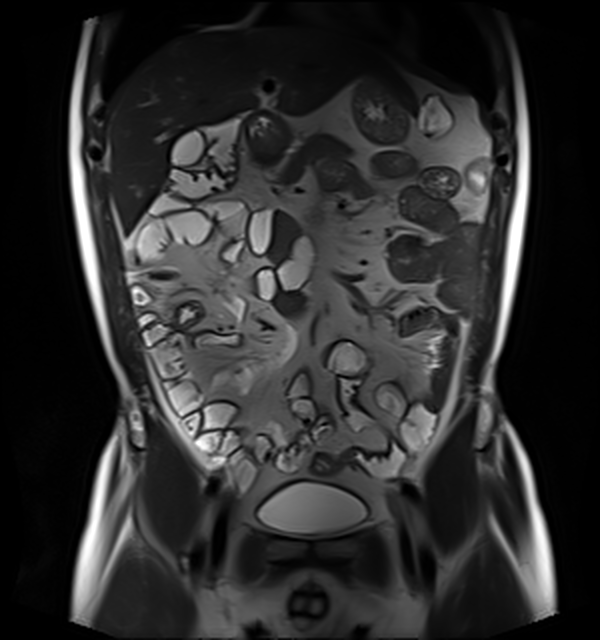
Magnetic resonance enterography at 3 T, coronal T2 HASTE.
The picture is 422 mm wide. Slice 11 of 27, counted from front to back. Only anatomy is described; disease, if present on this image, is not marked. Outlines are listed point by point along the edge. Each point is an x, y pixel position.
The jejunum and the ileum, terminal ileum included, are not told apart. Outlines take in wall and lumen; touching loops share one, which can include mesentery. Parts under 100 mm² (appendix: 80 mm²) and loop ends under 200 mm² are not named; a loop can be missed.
The slice passes through the stomach on both sides, the jejunum/ileum on both sides, the cecum on the right side, the ascending colon on the right side, the transverse colon on the left side, the descending colon on the left side and the sigmoid colon.
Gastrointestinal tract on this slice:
- Stomach: outline (258, 110) (269, 110) (276, 116) (283, 116) (293, 126) (291, 143) (281, 161) (265, 171) (252, 169) (244, 159) (246, 142) (242, 139) (240, 120); outline (364, 82) (379, 82) (403, 106) (409, 118) (409, 133) (401, 143) (378, 145) (358, 129) (352, 113) (352, 100) (356, 88)
- Jejunum/ileum: outline (204, 200) (241, 200) (250, 210) (279, 208) (299, 224) (302, 232) (311, 236) (315, 244) (315, 261) (311, 277) (303, 288) (307, 298) (303, 315) (286, 319) (271, 303) (254, 297) (252, 274) (262, 266) (273, 266) (274, 262) (267, 255) (256, 257) (244, 249) (235, 265) (226, 265) (218, 257) (222, 243) (219, 237) (212, 237) (197, 247) (170, 243) (163, 257) (153, 265) (134, 265) (132, 250) (136, 236) (150, 218) (189, 210); outline (186, 300) (199, 300) (205, 308) (205, 317) (194, 330) (217, 330) (233, 324) (243, 334) (241, 347) (186, 347) (183, 357) (193, 379) (208, 398) (229, 398) (241, 408) (233, 425) (247, 428) (250, 436) (265, 432) (272, 422) (281, 424) (290, 436) (302, 427) (290, 413) (284, 392) (300, 368) (309, 370) (313, 382) (311, 395) (322, 410) (327, 410) (335, 418) (337, 427) (313, 446) (299, 471) (282, 473) (271, 463) (264, 463) (255, 483) (247, 491) (240, 491) (227, 467) (212, 467) (208, 456) (194, 447) (180, 420) (170, 409) (146, 353) (146, 348) (159, 346) (172, 333) (172, 328) (164, 322) (168, 321) (172, 310); outline (248, 362) (257, 364) (259, 369) (247, 395) (236, 395) (231, 391) (210, 391) (210, 378) (218, 370) (231, 372); outline (232, 296) (241, 296) (247, 300) (247, 311) (241, 321) (236, 321) (226, 307) (226, 302); outline (284, 324) (289, 324) (295, 330) (297, 347) (295, 353) (285, 363) (280, 363) (282, 350) (286, 347) (286, 326); outline (332, 162) (353, 164) (361, 177) (373, 188) (373, 195) (367, 199) (356, 199) (349, 191) (324, 191) (318, 181) (318, 172) (324, 164); outline (340, 338) (357, 342) (367, 352) (371, 358) (371, 369) (365, 375) (338, 377) (324, 367) (324, 350); outline (380, 152) (409, 154) (420, 170) (428, 166) (449, 166) (459, 174) (459, 191) (449, 201) (462, 222) (471, 222) (483, 230) (471, 321) (463, 311) (448, 309) (436, 299) (439, 279) (431, 283) (400, 283) (390, 275) (386, 265) (386, 244) (392, 238) (402, 232) (415, 232) (428, 242) (437, 242) (442, 236) (406, 221) (398, 213) (400, 190) (408, 184) (415, 184) (418, 176) (414, 173) (395, 179) (376, 177) (372, 171) (372, 158); outline (448, 314) (463, 322) (463, 333) (457, 342) (447, 393) (441, 396) (443, 405) (437, 412) (439, 423) (427, 447) (421, 453) (410, 453) (398, 437) (398, 424) (404, 419) (404, 414) (398, 419) (382, 411) (374, 403) (372, 392) (378, 384) (395, 380) (403, 388) (409, 400) (408, 406) (430, 393) (430, 376) (426, 369) (430, 334) (434, 330) (446, 331)
- Cecum: outline (146, 310) (155, 310) (161, 316) (163, 325) (171, 328) (171, 333) (155, 347) (142, 345) (142, 334) (136, 325) (136, 316)
- Ascending colon: outline (138, 280) (143, 280) (159, 290) (159, 297) (145, 307) (132, 305) (126, 297) (128, 286); outline (166, 264) (171, 264) (179, 270) (179, 275) (175, 279) (166, 279) (158, 283) (155, 279) (150, 279) (142, 273) (150, 268); outline (232, 118) (241, 122) (237, 146) (237, 183) (227, 191) (214, 191) (203, 199) (192, 199) (189, 209) (150, 217) (150, 200) (162, 190) (167, 190) (172, 183) (170, 170) (187, 168) (196, 174) (205, 170) (208, 162) (204, 159) (204, 154) (208, 140) (204, 130) (208, 126) (223, 126)
- Transverse colon: outline (430, 92) (437, 92) (455, 116) (453, 129) (439, 139) (422, 135) (414, 117) (420, 102)
- Descending colon: outline (476, 158) (483, 158) (487, 162) (487, 185) (483, 193) (474, 193) (464, 179) (464, 168)
- Sigmoid colon: outline (388, 430) (401, 440) (411, 454) (395, 481) (380, 481) (368, 477) (361, 469) (352, 469) (347, 465) (337, 473) (325, 477) (310, 473) (308, 466) (316, 452) (337, 456) (346, 448) (360, 446) (366, 450) (381, 450) (386, 445) (384, 434); outline (360, 376) (365, 377) (359, 382) (359, 401) (363, 409) (375, 418) (375, 423) (361, 431) (350, 431) (342, 421) (344, 412) (336, 399) (336, 380); outline (422, 306) (441, 308) (445, 312) (445, 329) (426, 327) (415, 335) (400, 335) (400, 316)